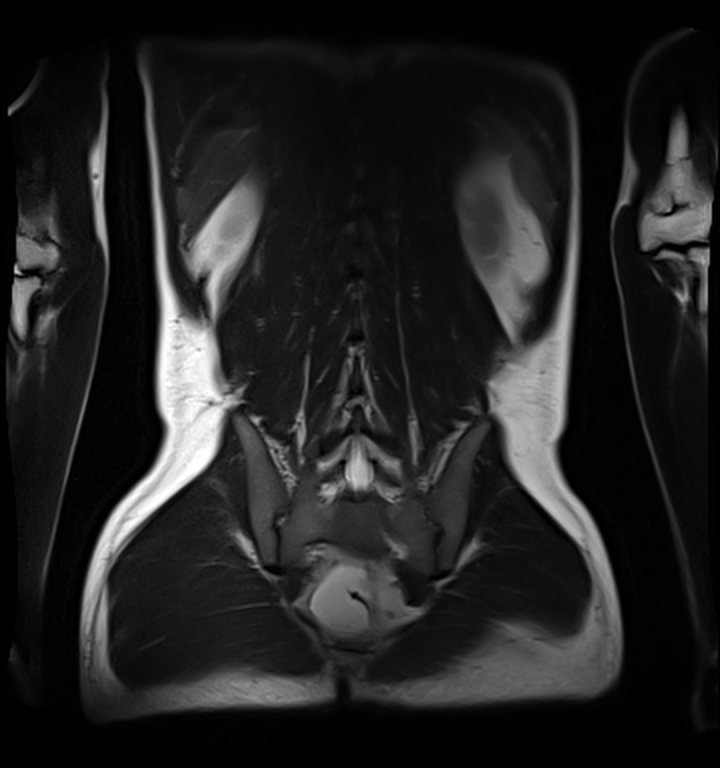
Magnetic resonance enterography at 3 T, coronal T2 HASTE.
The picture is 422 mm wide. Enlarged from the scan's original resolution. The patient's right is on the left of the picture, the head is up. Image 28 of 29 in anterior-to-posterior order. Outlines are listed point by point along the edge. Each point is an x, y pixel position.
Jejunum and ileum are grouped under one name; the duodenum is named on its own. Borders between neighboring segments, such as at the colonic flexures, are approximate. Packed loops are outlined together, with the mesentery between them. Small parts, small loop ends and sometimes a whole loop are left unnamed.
The rectum is seen at outline 334,562 365,566 377,590 371,631 349,643 328,641 312,625 306,609 312,588.